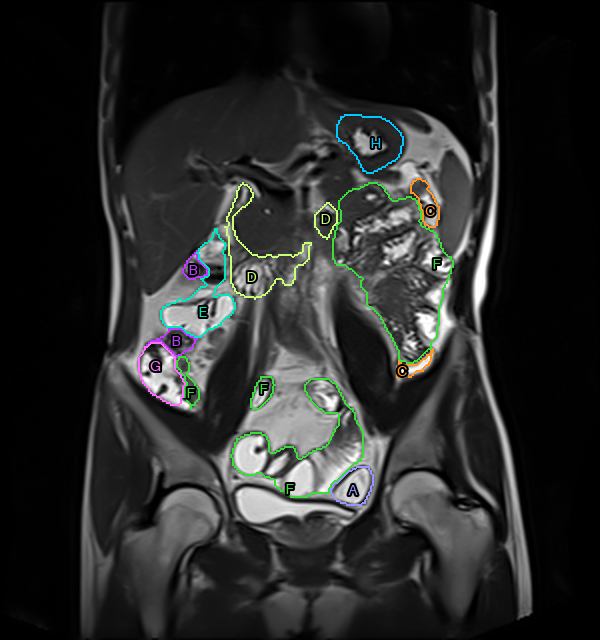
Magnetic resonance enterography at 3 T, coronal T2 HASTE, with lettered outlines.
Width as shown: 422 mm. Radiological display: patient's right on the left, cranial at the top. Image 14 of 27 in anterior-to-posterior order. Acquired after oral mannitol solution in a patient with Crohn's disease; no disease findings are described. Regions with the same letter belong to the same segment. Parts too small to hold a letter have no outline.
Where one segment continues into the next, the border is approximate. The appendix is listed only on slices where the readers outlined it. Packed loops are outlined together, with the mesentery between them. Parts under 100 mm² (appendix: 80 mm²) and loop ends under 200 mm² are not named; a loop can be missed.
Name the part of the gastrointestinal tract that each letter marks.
A: sigmoid colon
B: ascending colon
C: descending colon
D: duodenum
E: transverse colon
F: small intestine (jejunum and ileum)
G: cecum
H: stomach